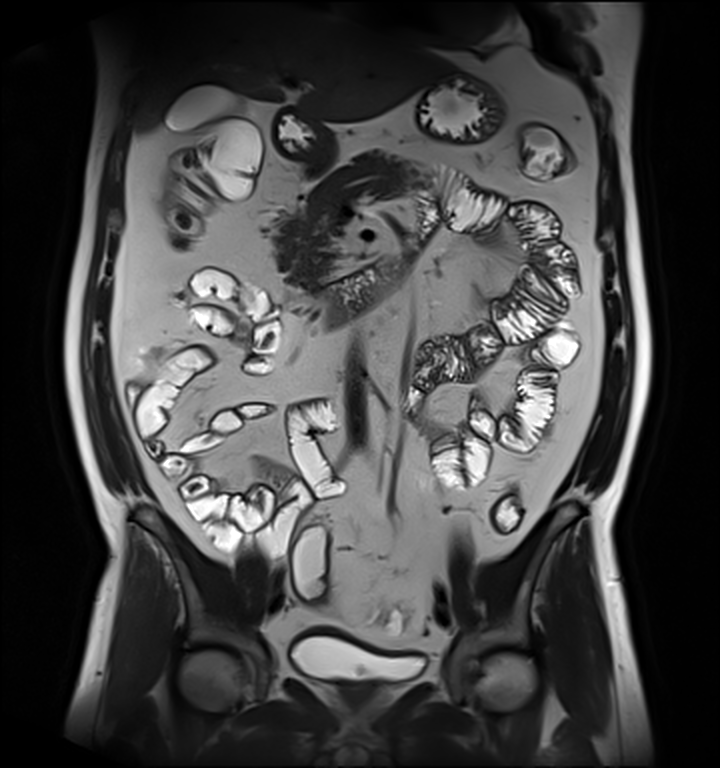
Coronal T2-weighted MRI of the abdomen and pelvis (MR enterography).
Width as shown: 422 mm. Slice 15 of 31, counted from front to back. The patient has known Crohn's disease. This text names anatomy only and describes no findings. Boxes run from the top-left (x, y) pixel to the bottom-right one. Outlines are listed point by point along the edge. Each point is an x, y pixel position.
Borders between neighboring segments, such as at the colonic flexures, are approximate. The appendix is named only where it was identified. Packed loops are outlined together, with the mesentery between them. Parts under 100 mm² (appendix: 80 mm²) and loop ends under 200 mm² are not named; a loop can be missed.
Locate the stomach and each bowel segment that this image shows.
Seen on this image: the stomach on both sides, the duodenum on both sides, the small bowel on both sides, the ascending colon on the right side, the transverse colon on both sides, the descending colon on the left side and the sigmoid colon on both sides.
Stomach, 2 separate parts: box (270, 106) to (319, 163); box (414, 74) to (505, 145).
The duodenum lies in 2 separate regions: outline 322,124 325,124 337,134 337,157 335,158 335,163 321,177 302,179 300,177 300,168 304,165 302,160 304,158 315,158 320,153 320,126; outline 438,164 455,172 455,193 437,220 433,241 425,246 407,277 379,305 360,313 343,329 326,331 324,312 314,309 311,303 302,303 300,296 315,294 318,288 361,270 368,262 405,254 416,233 416,192 424,174.
Small bowel, 4 separate parts: outline 186,342 209,344 219,363 196,377 175,407 169,410 169,425 157,434 168,450 175,450 182,438 205,430 208,416 226,406 240,402 269,402 277,409 267,417 248,421 243,429 224,437 211,451 192,455 189,458 191,467 179,479 166,479 152,465 142,447 142,438 130,410 136,407 160,360; outline 200,266 215,266 237,276 240,284 259,286 279,304 279,355 273,373 261,377 242,373 240,362 244,356 229,339 204,335 189,315 168,307 168,288 187,282; outline 308,396 327,396 333,402 337,429 316,431 315,435 335,473 347,480 347,491 331,499 318,499 302,513 293,524 291,543 279,559 264,557 255,541 245,539 235,553 220,551 188,515 178,493 182,480 203,474 211,480 214,494 245,494 250,484 261,482 279,496 284,488 258,475 258,460 289,464 295,475 302,477 288,455 286,408; outline 456,170 465,172 484,190 499,190 512,200 537,198 551,206 563,220 561,239 573,250 583,293 577,299 569,298 569,309 563,318 575,328 581,353 571,367 563,370 555,396 555,413 543,439 527,451 510,451 497,460 483,485 446,501 430,465 428,444 432,440 416,425 416,420 427,416 439,422 446,432 459,430 468,417 470,390 479,392 484,408 505,412 516,401 518,380 532,365 523,349 508,345 481,368 479,379 471,383 446,381 436,387 415,417 400,409 400,396 408,391 420,340 438,332 457,336 462,330 487,322 492,300 512,289 520,264 530,261 520,247 520,234 509,221 504,221 499,231 464,233 447,227 438,231 438,220 456,193.
The ascending colon occupies outline 192,146 201,148 220,168 257,174 257,187 247,199 218,201 205,222 199,243 178,253 164,237 162,192 168,158 176,148.
The transverse colon lies in 2 separate regions: box (194, 116) to (265, 173); box (520, 142) to (577, 183).
The descending colon lies at box (514, 120) to (563, 155).
The sigmoid colon appears in 3 parts: box (288, 516) to (333, 607); outline 376,606 381,606 379,609 384,614 393,610 394,606 405,612 407,625 403,631 388,635 382,631 383,623 362,623; box (488, 484) to (525, 535).